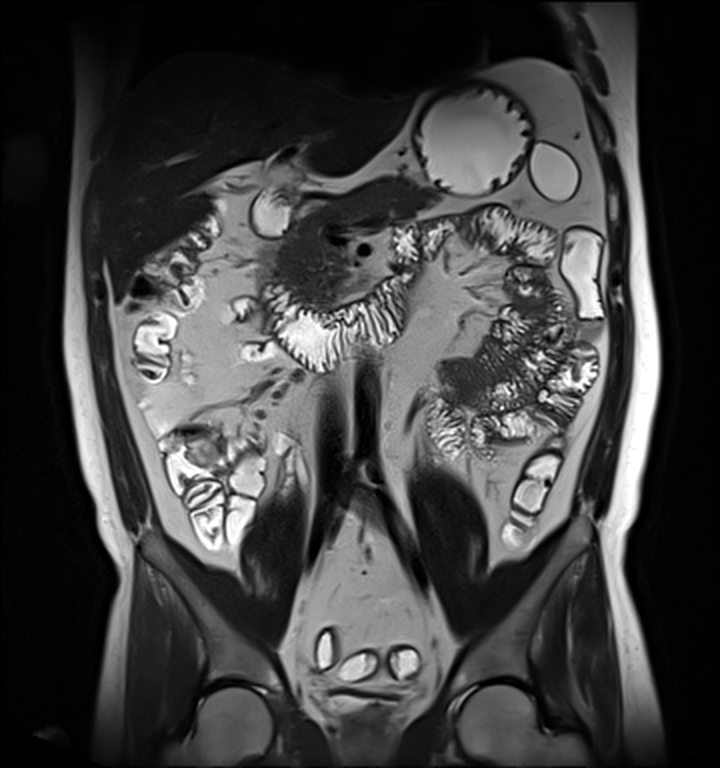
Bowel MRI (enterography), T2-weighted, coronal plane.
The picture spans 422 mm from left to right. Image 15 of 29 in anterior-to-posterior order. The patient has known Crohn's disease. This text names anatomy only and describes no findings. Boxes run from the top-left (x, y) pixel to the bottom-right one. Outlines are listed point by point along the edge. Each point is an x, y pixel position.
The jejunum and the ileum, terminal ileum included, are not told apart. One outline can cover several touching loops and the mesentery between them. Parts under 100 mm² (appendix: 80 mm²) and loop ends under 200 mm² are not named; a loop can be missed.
{"stomach": "box (410, 78) to (535, 197)", "duodenum": "box (248, 186) to (295, 243); outline 412,220 421,224 423,265 411,294 411,313 403,333 391,345 362,349 344,357 337,369 329,373 312,373 294,361 264,325 256,283 260,254 266,248 275,252 283,277 304,304 316,310 333,310 361,298 392,273 390,228", "small intestine": "outline 194,272 205,284 205,299 199,309 179,320 177,335 171,342 171,371 165,381 152,385 132,365 134,328 152,310 164,305 162,298 168,288; outline 182,422 217,426 228,440 242,428 254,424 268,436 283,432 299,446 307,477 305,481 284,489 282,458 268,449 265,452 267,483 243,539 237,545 208,551 196,539 178,498 188,491 190,480 213,480 232,465 232,460 201,441 178,437 174,430; box (230, 294) to (261, 323); box (238, 332) to (281, 363); outline 490,202 501,202 518,218 539,220 557,232 557,255 547,275 563,292 573,317 597,346 599,375 565,431 527,443 502,445 493,459 444,459 428,437 420,394 436,379 434,370 440,360 465,358 478,349 500,306 508,301 502,278 510,260 505,255 468,247 459,237 450,237 433,261 424,261 420,220 459,214", "cecum": "outline 178,424 173,430 178,438 201,442 206,448 231,460 231,465 213,479 190,479 187,491 181,497 176,497 168,487 162,454 158,449 158,442", "ascending colon": "outline 158,266 173,266 176,270 191,270 193,273 177,285 168,287 161,299 134,299 132,286 136,278", "transverse colon": "outline 210,216 219,220 221,231 215,238 215,245 207,248 195,271 158,265 158,260 182,237 186,226 197,228; box (526, 140) to (575, 203)", "descending colon": "outline 558,432 563,432 567,438 567,453 551,491 548,493 537,485 514,485 512,482 520,475 520,468 528,456 541,448 548,436; box (558, 224) to (605, 329)", "sigmoid colon": "outline 324,626 337,628 340,658 360,648 375,648 383,654 394,644 409,644 421,654 421,671 413,681 394,681 385,671 380,671 373,679 361,683 340,681 335,667 316,671 312,655 314,636; box (500, 486) to (549, 549)"}